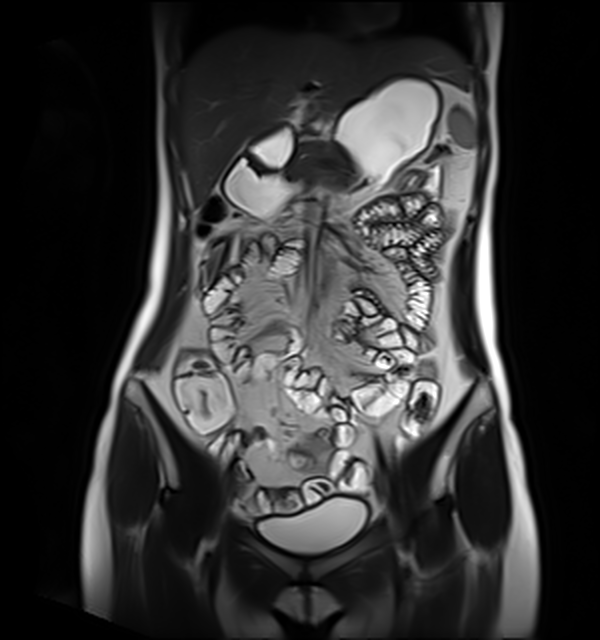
Coronal T2-weighted MRI of the abdomen and pelvis (MR enterography).
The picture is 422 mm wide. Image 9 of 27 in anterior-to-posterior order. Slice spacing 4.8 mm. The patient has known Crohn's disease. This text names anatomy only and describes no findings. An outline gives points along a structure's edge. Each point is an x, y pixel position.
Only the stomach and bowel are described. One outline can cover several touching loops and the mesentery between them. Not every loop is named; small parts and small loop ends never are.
The slice passes through the stomach on both sides, the duodenum, the jejunum/ileum on both sides, the cecum on the right side, the ascending colon on the right side, the transverse colon on both sides, the descending colon on the left side and the sigmoid colon.
The stomach appears in 2 parts: outline 244,152 262,166 283,170 290,180 301,184 301,193 289,204 283,217 275,221 258,221 230,205 224,197 220,189 222,176; outline 396,76 421,76 441,90 443,109 431,143 415,161 398,171 379,193 373,187 350,189 356,174 346,152 332,139 334,122 350,102.
Duodenum: outline 282,122 295,126 297,149 293,159 283,169 272,169 250,157 244,150 252,138 273,130.
The jejunum/ileum lies in 2 separate regions: outline 408,170 417,170 415,189 428,200 439,200 453,226 453,233 441,248 441,261 437,264 441,279 433,288 429,329 435,338 435,347 417,356 413,381 405,399 395,409 381,419 364,417 361,420 357,437 349,448 353,457 335,484 337,491 297,513 252,515 242,504 258,486 299,486 310,476 324,475 331,447 315,454 317,467 311,471 294,469 286,454 292,446 303,444 318,428 331,426 332,420 323,413 302,413 286,395 279,371 274,371 267,379 244,381 229,369 220,367 206,337 210,322 202,313 200,300 204,299 206,288 218,274 238,261 238,248 244,238 257,238 262,232 273,232 282,238 303,238 307,242 307,251 293,275 268,277 267,259 245,270 245,279 233,294 241,302 245,320 237,337 254,354 266,350 281,352 288,341 284,328 295,326 305,340 303,367 319,366 331,387 340,396 347,396 352,388 362,383 364,374 376,371 373,365 362,359 362,346 357,341 344,343 336,341 332,335 332,326 342,315 344,302 352,297 350,290 354,286 373,290 387,311 398,320 402,319 408,297 394,264 377,251 360,245 352,231 350,216 356,208 378,196 397,194 400,191 398,182, not counting the area inside outline 366,330 371,330 373,332 375,343 370,343 364,337 364,332; outline 254,426 265,428 275,442 275,449 270,451 265,445 250,445 243,452 241,457 253,472 253,481 242,487 234,479 228,459 234,443 232,432 236,428 249,432.
The cecum is seen at outline 220,428 229,430 233,443 223,459 214,463 210,461 206,450 212,443 216,430.
Ascending colon: outline 180,348 207,348 217,358 221,371 231,384 237,409 223,427 209,435 194,433 174,405 170,374.
The transverse colon appears in 2 parts: outline 210,194 219,194 227,206 227,217 217,226 215,233 237,232 239,247 237,261 222,269 207,287 200,287 198,264 204,242 196,237 194,224 202,202; outline 436,144 447,144 451,148 451,153 449,155 444,155 439,159 434,159 433,161 424,163 424,160 428,157 428,154.
The descending colon is seen at outline 434,160 439,160 443,166 441,195 432,195 422,189 426,181 426,164.
The sigmoid colon appears in 2 parts: outline 352,458 363,458 367,462 371,483 367,491 342,493 338,491 336,484; outline 418,372 422,376 437,374 435,381 441,386 441,403 435,417 417,439 396,447 398,420 406,407 408,390 420,375.